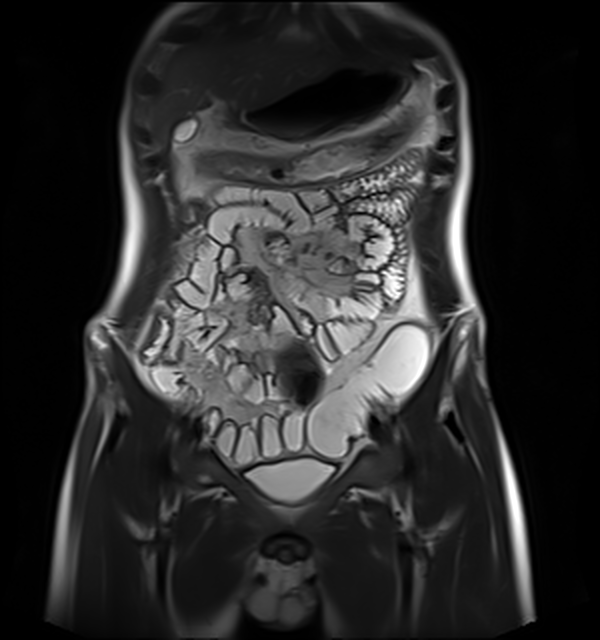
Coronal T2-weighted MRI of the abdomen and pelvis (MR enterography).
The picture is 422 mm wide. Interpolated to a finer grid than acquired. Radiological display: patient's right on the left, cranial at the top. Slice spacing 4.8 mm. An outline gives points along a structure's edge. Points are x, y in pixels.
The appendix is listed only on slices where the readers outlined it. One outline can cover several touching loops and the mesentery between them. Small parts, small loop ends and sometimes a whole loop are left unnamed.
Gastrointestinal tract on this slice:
- Stomach: outline (376, 64) (413, 68) (415, 75) (393, 109) (367, 123) (351, 129) (334, 129) (309, 143) (276, 139) (238, 123) (240, 108) (281, 96) (294, 84) (325, 78) (342, 66)
- Small bowel: outline (408, 148) (419, 148) (423, 152) (423, 181) (417, 188) (409, 221) (405, 224) (409, 248) (405, 297) (393, 313) (382, 313) (375, 320) (375, 331) (363, 345) (328, 365) (328, 371) (316, 357) (314, 346) (308, 339) (311, 333) (268, 339) (250, 327) (245, 303) (224, 301) (209, 310) (231, 320) (227, 335) (237, 336) (239, 349) (248, 358) (255, 358) (260, 348) (273, 348) (279, 352) (271, 356) (273, 373) (281, 391) (289, 399) (285, 403) (269, 403) (280, 410) (303, 412) (303, 449) (299, 453) (288, 453) (249, 465) (236, 465) (222, 457) (213, 445) (202, 439) (202, 412) (210, 406) (219, 406) (226, 418) (243, 424) (259, 416) (266, 406) (242, 401) (230, 391) (221, 373) (206, 377) (202, 371) (204, 360) (194, 353) (189, 341) (183, 346) (179, 369) (192, 386) (203, 390) (201, 403) (168, 399) (152, 383) (148, 368) (138, 361) (138, 348) (146, 339) (154, 312) (164, 305) (170, 284) (182, 271) (178, 257) (178, 248) (186, 243) (180, 221) (182, 208) (190, 200) (203, 200) (209, 204) (210, 192) (216, 186) (227, 184) (228, 180) (288, 188) (325, 184) (344, 176) (375, 170), excluding the area inside outline (244, 228) (265, 232) (263, 245) (278, 264) (290, 253) (288, 236) (339, 228) (352, 242) (359, 244) (359, 255) (355, 259) (338, 255) (327, 264) (327, 271) (334, 276) (347, 276) (351, 282) (349, 291) (341, 295) (316, 293) (311, 297) (294, 291) (289, 296) (293, 309) (286, 309) (274, 297) (266, 274) (255, 265) (242, 263) (236, 238)
- Transverse colon: outline (406, 106) (417, 110) (417, 119) (405, 141) (391, 155) (376, 161) (365, 171) (348, 173) (331, 181) (297, 187) (248, 183) (204, 175) (194, 165) (198, 154) (222, 150) (266, 158) (291, 158) (344, 136) (361, 138) (378, 128) (385, 128)
- Descending colon: outline (398, 320) (421, 322) (431, 332) (427, 369) (399, 401) (376, 375) (372, 364) (366, 361)
- Sigmoid colon: outline (300, 338) (311, 342) (315, 357) (325, 370) (324, 394) (346, 374) (367, 362) (397, 402) (391, 413) (372, 409) (365, 416) (363, 435) (355, 438) (357, 441) (351, 453) (343, 459) (334, 461) (320, 457) (304, 445) (304, 412) (308, 408) (298, 407) (286, 395) (274, 371) (274, 356) (283, 354) (290, 342)